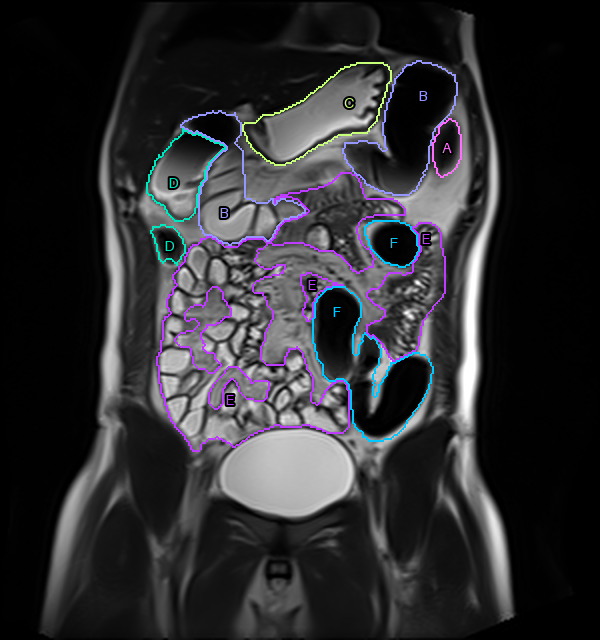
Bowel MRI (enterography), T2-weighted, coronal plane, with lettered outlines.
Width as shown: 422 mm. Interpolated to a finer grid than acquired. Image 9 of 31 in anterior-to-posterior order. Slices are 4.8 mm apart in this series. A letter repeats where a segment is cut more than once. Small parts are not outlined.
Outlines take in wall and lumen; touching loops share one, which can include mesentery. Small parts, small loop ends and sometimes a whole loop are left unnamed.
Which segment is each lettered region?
A: descending colon
B: transverse colon
C: stomach
D: ascending colon
E: small intestine
F: sigmoid colon